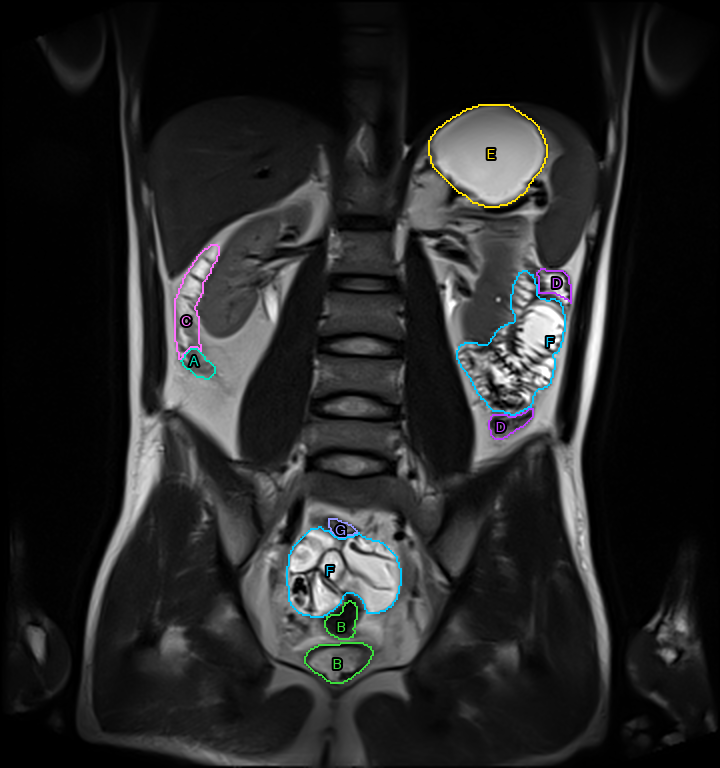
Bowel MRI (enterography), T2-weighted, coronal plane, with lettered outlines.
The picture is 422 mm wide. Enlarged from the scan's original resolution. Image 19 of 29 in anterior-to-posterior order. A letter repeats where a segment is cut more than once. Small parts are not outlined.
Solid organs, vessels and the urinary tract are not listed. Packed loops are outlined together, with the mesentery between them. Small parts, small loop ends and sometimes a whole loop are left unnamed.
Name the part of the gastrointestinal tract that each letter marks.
A: cecum
B: rectum
C: ascending colon
D: descending colon
E: stomach
F: small intestine (jejunum and ileum)
G: sigmoid colon